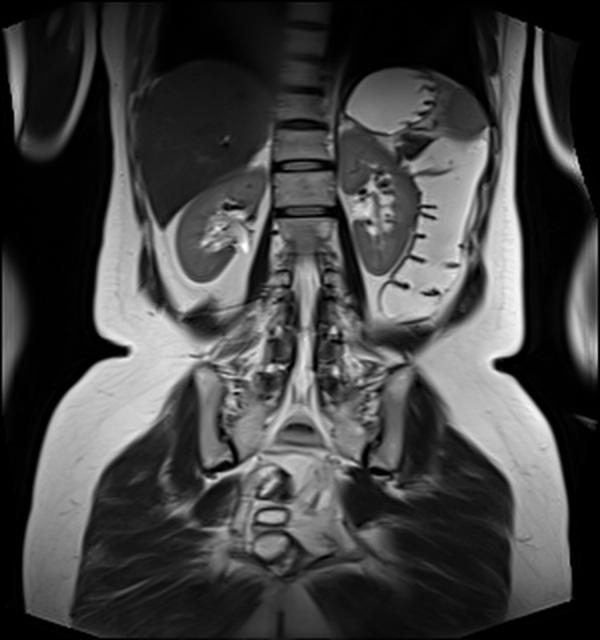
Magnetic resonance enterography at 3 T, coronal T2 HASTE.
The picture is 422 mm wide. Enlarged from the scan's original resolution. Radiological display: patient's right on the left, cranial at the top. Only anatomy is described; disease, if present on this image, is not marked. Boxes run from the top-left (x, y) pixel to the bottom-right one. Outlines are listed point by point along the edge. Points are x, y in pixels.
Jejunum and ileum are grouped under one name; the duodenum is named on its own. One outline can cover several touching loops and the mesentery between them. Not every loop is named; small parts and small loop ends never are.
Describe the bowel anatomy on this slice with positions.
Seen on this image: the stomach on the left side, the descending colon on the left side, the sigmoid colon and the rectum.
The stomach occupies box (342, 64) to (437, 135).
The descending colon lies at outline 444,136 458,142 485,138 489,148 467,222 463,259 455,281 441,296 429,319 398,323 384,317 380,311 378,292 408,253 414,235 418,190 410,164 436,138.
Sigmoid colon: outline 264,464 275,464 283,468 291,479 289,483 278,485 258,499 256,486 260,480 256,475 256,468.
Rectum, 2 separate parts: box (252, 506) to (305, 563); outline 282,484 289,484 291,499 287,501 260,499.